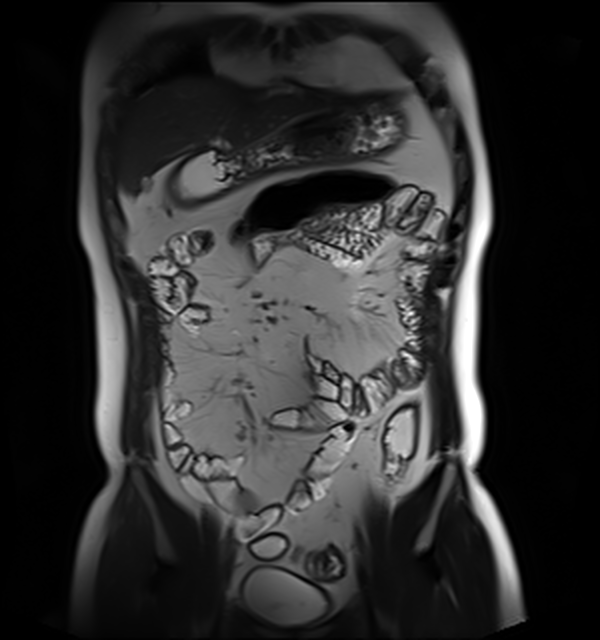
Coronal T2-weighted MRI of the abdomen and pelvis (MR enterography).
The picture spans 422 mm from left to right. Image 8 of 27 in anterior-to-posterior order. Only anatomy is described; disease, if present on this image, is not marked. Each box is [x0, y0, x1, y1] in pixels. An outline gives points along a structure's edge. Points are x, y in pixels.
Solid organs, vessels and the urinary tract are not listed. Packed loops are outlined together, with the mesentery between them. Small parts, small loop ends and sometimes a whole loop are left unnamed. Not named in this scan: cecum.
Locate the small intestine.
Box [146, 230, 213, 337]; outline 398,184 415,184 422,190 433,192 435,207 441,208 447,216 439,247 431,262 433,271 425,292 421,324 423,379 413,389 400,389 377,411 357,422 357,439 341,465 331,474 331,485 323,499 314,501 299,513 286,511 279,523 259,539 242,543 230,531 228,514 219,505 208,505 188,495 178,481 178,474 168,465 158,415 162,387 158,342 162,338 169,342 171,371 175,376 173,393 193,404 193,411 175,422 183,441 197,454 191,460 191,471 210,482 237,478 244,488 255,494 258,510 276,502 283,504 292,484 304,477 304,466 326,434 323,431 308,433 274,429 268,425 268,418 276,410 303,406 312,397 312,388 306,379 310,368 304,357 304,344 314,356 329,360 340,372 347,372 356,380 382,362 396,357 406,337 394,302 406,293 404,284 398,279 398,266 400,252 408,238 393,229 384,229 381,243 371,255 359,265 341,269 295,245 282,245 256,271 250,263 246,244 256,238 285,236 322,214 379,202.
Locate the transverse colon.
Outline 334,168 381,172 391,176 397,185 379,201 322,213 277,237 256,237 243,245 230,243 232,224 244,215 246,206 264,186.
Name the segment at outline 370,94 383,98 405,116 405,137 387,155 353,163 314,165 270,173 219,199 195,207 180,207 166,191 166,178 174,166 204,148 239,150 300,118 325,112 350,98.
Stomach.
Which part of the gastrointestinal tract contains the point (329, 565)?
Sigmoid colon.
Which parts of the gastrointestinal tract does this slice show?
This slice shows the stomach on both sides of the midline, the small intestine on both sides of the midline, the transverse colon on both sides of the midline, the descending colon on the patient's left and the sigmoid colon.